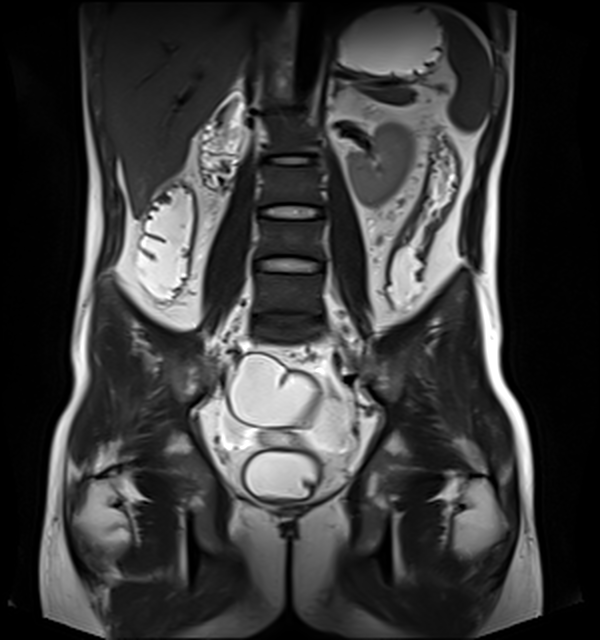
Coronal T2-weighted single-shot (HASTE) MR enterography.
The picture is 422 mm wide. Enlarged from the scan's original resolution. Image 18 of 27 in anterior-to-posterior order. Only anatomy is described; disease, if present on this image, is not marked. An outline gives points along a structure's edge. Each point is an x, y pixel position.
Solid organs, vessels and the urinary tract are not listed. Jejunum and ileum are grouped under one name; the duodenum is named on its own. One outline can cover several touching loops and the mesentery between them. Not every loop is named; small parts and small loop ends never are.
The slice passes through the stomach on the patient's left, the duodenum on the patient's right, the small intestine (jejunum and ileum) on the patient's right, the ascending colon on the patient's right, the descending colon on the patient's left, the sigmoid colon on both sides of the midline and the rectum.
Bowel segments:
- Stomach: outline 382,2 423,2 437,12 443,24 443,49 439,61 427,73 411,79 372,77 344,69 336,63 336,40 340,32 356,16
- Duodenum: outline 232,90 241,92 245,104 239,124 239,165 233,189 227,195 218,195 202,185 198,173 198,130
- Small intestine (jejunum and ileum): outline 222,404 236,422 257,428 257,439 247,449 224,449 220,437
- Ascending colon: outline 178,182 193,188 197,196 197,231 191,275 171,305 158,305 138,283 134,258 150,200
- Descending colon: outline 438,124 447,130 459,154 461,183 445,223 433,236 423,289 417,301 407,311 392,311 384,295 386,254 420,197 432,145 432,130
- Sigmoid colon: outline 246,350 269,352 277,356 285,368 283,381 263,425 236,421 222,399 224,376; outline 326,398 341,400 349,410 349,421 335,449 314,455 302,447 294,432 316,415
- Rectum: outline 284,364 309,372 321,384 319,401 307,423 291,431 302,448 319,458 323,464 323,479 315,493 305,501 264,503 242,487 240,468 250,454 266,449 258,439 260,430 256,426 263,426 270,415 274,398 284,381